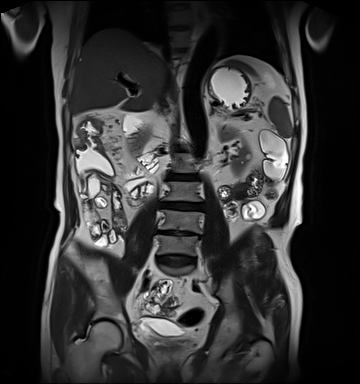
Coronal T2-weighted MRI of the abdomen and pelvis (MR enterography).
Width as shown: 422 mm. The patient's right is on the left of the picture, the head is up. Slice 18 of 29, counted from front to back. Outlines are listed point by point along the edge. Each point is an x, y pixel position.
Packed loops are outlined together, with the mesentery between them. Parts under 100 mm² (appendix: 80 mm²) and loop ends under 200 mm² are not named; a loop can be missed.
The slice passes through the stomach on the patient's left, the duodenum, the small intestine on both sides of the midline, the cecum on the patient's right, the ascending colon on the patient's right, the descending colon on the patient's left and the sigmoid colon.
Gastrointestinal tract on this slice:
- Stomach: outline 219,65 238,67 247,73 250,79 251,91 250,98 244,105 236,109 225,108 221,102 207,92 209,76 213,69
- Duodenum: outline 123,114 133,114 141,120 141,128 137,130 138,135 135,139 135,142 131,143 138,145 138,150 141,153 146,150 150,150 154,153 154,157 159,166 157,171 150,173 133,155 133,152 130,151 129,148 132,146 128,145 127,138 124,135 125,133 122,130 121,125
- Small intestine: outline 90,174 99,180 101,190 97,195 104,197 107,201 107,205 99,213 110,222 112,229 115,228 111,220 113,216 111,208 113,185 114,184 116,188 121,191 120,200 124,206 122,209 128,221 130,232 125,233 115,228 118,241 114,244 109,243 107,246 96,246 94,244 96,241 91,238 88,226 83,219 84,200 78,192 78,186 80,180 87,178; outline 138,167 141,169 143,173 141,176 134,177 132,179 148,178 152,182 151,184 154,187 154,190 152,193 148,193 145,190 142,196 140,192 139,199 135,200 130,194 131,192 128,191 124,185 129,180 125,177 129,173 136,171, not counting the area inside outline 142,183 143,183 145,185 146,185 146,186 145,187 145,188 145,187 143,185 142,185 140,187 138,185 139,185 140,184 141,184; outline 162,278 170,279 172,282 172,288 171,291 158,303 160,313 151,313 145,308 145,303 149,301 143,298 143,294 157,280; outline 253,169 261,171 267,180 276,183 276,184 269,186 264,182 262,189 257,195 247,197 245,199 231,199 239,205 239,215 235,220 228,221 222,211 224,203 218,195 216,189 220,185 228,185 230,187 232,185 235,185 237,181 244,181 246,176; outline 271,189 276,191 277,196 275,198 269,199 264,196 264,194
- Cecum: outline 94,173 96,173 100,176 103,180 113,183 110,194 108,194 102,189 100,184 100,179 94,175
- Ascending colon: outline 87,116 103,122 102,134 99,137 104,152 114,169 115,176 113,181 103,179 97,172 90,173 87,177 80,179 75,173 74,151 77,145 81,144 76,129 79,123
- Descending colon: outline 249,199 260,200 265,206 266,212 264,216 257,221 244,221 241,217 241,204; outline 263,129 272,131 286,143 289,160 287,170 281,181 274,182 270,180 262,170 264,156 258,144 258,134; outline 265,72 269,73 274,79 274,87 269,87 264,82 263,74
- Sigmoid colon: outline 171,294 177,297 178,301 181,302 181,304 176,310 176,314 173,317 165,315 160,307 161,303 163,304 167,297; outline 194,307 201,307 205,312 205,319 198,325 183,326 176,321 184,311